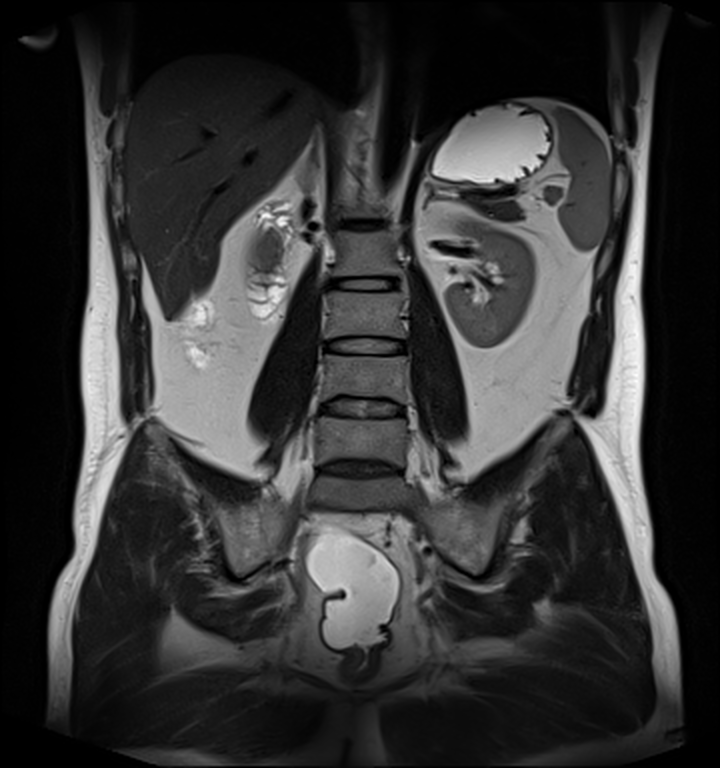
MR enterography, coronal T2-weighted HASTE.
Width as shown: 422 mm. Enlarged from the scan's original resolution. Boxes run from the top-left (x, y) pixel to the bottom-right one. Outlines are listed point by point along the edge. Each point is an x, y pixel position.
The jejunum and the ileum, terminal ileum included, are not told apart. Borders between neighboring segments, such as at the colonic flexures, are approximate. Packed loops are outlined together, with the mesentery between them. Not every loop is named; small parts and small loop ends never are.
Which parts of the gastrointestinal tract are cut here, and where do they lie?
Stomach: box (428, 100) to (553, 185).
The duodenum appears in 2 parts: box (246, 270) to (287, 319); box (254, 200) to (295, 247).
Sigmoid colon: box (304, 526) to (387, 595).
The rectum lies at outline 384,558 399,568 403,578 401,599 389,624 391,643 381,652 379,669 369,681 350,683 340,677 342,656 320,641 322,600 359,586.